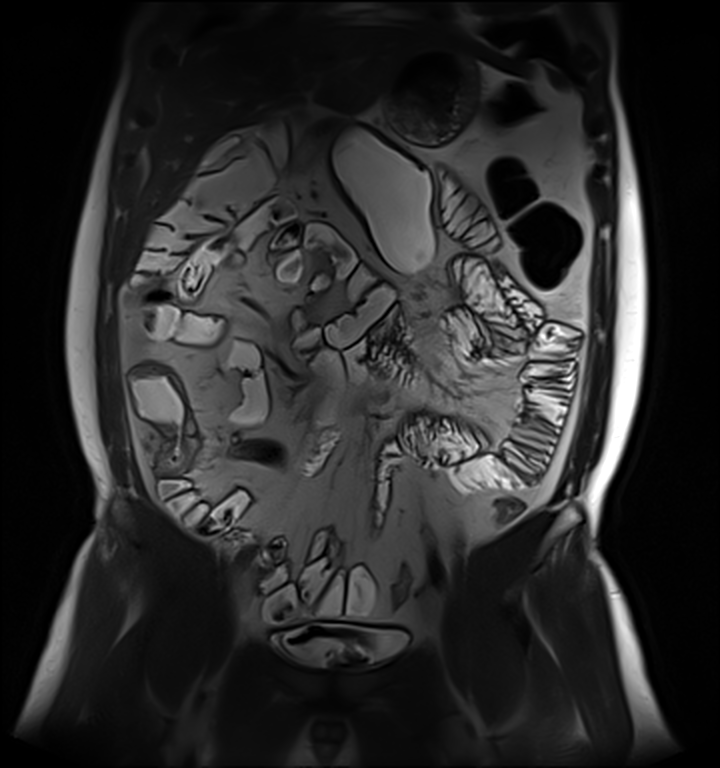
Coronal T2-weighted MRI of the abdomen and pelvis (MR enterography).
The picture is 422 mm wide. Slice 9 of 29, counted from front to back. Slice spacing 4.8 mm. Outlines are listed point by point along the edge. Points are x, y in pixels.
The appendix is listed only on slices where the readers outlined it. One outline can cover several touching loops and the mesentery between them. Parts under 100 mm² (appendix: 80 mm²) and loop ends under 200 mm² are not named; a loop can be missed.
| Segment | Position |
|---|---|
| stomach | outline 344,120 359,120 379,128 435,174 439,182 435,206 439,247 427,269 413,275 392,271 376,255 362,224 334,189 324,160 330,155; outline 422,48 443,48 477,74 473,117 443,147 412,145 394,133 386,119 388,92 396,68 406,56 |
| duodenum | outline 320,118 343,120 339,133 331,142 329,155 303,173 290,171 288,164 302,141 304,130 |
| small bowel | outline 266,198 291,198 302,220 317,218 335,226 361,259 395,286 413,334 409,347 415,356 417,375 409,387 377,379 354,385 343,378 343,391 333,408 335,427 341,437 325,467 313,477 304,475 302,464 314,449 310,424 328,382 317,367 308,367 290,349 286,318 294,306 308,303 308,294 303,283 288,289 274,279 266,261 265,237 253,246 241,267 220,267 191,306 196,312 223,314 229,320 229,333 217,347 196,349 171,341 152,341 144,333 142,302 168,291 170,274 204,238 225,232 256,202, excluding the area inside outline 336,284 341,284 349,307 323,321 314,319 310,302 325,296; outline 182,416 195,416 201,433 213,448 211,459 193,472 195,485 206,500 217,502 234,486 245,486 253,494 253,505 245,518 249,527 262,544 274,536 287,540 294,576 304,565 312,534 324,526 335,528 345,544 343,563 365,564 381,593 391,598 393,611 377,623 319,619 287,625 266,623 260,613 262,600 254,587 256,574 246,558 232,557 217,539 182,527 156,497 152,454 144,445 152,428 144,422 177,422; outline 234,336 251,338 261,346 271,392 269,417 259,427 245,433 252,438 271,438 279,442 287,452 283,467 232,459 226,453 234,431 228,414 240,401 238,374 222,369 222,360; outline 442,170 453,172 489,210 501,236 501,247 487,257 501,262 543,304 550,318 575,324 585,332 577,387 551,467 539,483 515,491 484,489 462,495 441,471 430,471 413,457 404,457 393,472 393,495 383,527 374,529 370,502 376,452 386,438 396,433 408,412 425,408 467,420 479,426 495,448 510,433 520,399 519,363 507,367 460,363 450,349 448,336 438,325 440,314 460,301 456,286 446,275 446,262 464,249 448,237 438,221 438,180 |
| ascending colon | outline 142,360 163,362 179,374 193,415 182,415 177,421 142,421 136,417 128,372; outline 190,182 210,192 277,192 277,195 256,201 237,223 225,231 204,237 185,256 183,263 165,278 159,297 142,301 142,292 132,285 136,264 150,236 154,235 156,224 176,205 |
| transverse colon | outline 280,118 289,120 293,143 289,161 279,172 277,191 210,191 190,181 198,172 221,168 232,158 245,154 262,128; outline 504,80 517,80 531,86 545,104 545,111 531,121 494,133 482,121 482,104 |
| descending colon | outline 504,154 523,160 539,186 540,200 561,204 583,228 583,247 577,259 565,279 551,289 536,287 524,275 518,248 506,233 506,222 496,215 488,193 486,168 |
| sigmoid colon | outline 402,560 411,568 413,585 407,601 394,609 390,586 398,577; outline 506,496 523,500 527,509 513,521 496,525 492,519 492,502 |